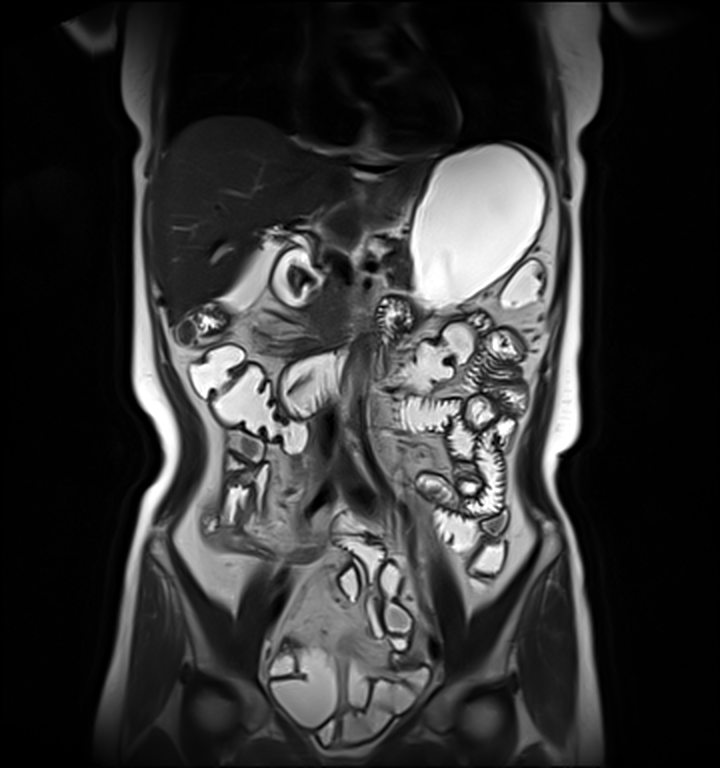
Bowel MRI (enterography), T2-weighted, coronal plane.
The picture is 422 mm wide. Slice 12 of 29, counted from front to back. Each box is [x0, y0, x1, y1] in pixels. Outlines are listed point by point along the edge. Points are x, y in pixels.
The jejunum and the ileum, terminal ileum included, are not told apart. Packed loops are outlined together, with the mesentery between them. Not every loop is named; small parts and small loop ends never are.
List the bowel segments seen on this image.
This slice shows the stomach on the patient's left, the duodenum on both sides of the midline, the jejunum/ileum on both sides of the midline, the appendix on the patient's right, the cecum on the patient's right, the ascending colon on the patient's right, the transverse colon on both sides of the midline, the descending colon on the patient's left and the sigmoid colon.
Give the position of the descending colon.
Outline 502,506 507,506 511,512 511,521 505,530 509,540 507,567 493,580 489,591 480,593 470,587 464,564 468,554 486,541 486,532 480,527 480,522 499,512.
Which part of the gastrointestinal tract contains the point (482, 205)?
Stomach.
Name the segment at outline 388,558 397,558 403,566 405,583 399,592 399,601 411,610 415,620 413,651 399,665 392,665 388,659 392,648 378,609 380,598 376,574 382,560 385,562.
Sigmoid colon.
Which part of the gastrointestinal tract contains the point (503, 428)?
Jejunum/ileum.
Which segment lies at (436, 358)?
Transverse colon.
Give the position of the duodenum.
Box [268, 228, 325, 311]; box [276, 346, 349, 421]; box [354, 292, 419, 381].